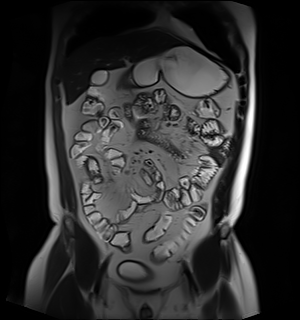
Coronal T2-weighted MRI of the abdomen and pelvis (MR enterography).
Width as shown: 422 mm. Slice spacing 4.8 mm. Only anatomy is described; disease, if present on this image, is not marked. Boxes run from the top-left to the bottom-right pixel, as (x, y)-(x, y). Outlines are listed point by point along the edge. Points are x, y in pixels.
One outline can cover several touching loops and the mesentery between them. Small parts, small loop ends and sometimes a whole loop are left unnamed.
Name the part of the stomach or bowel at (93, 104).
Transverse colon.
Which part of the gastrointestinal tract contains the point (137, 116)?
Small intestine (jejunum and ileum).
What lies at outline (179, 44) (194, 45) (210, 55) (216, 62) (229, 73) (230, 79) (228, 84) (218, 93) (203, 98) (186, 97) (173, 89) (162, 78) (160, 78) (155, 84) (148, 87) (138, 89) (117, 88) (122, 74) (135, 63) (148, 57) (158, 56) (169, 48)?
Stomach.
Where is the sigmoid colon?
Box (109, 230)-(131, 254); outline (162, 214) (169, 214) (172, 216) (172, 220) (169, 226) (164, 234) (155, 241) (144, 243) (142, 241) (144, 232) (151, 227); outline (205, 202) (209, 204) (209, 208) (203, 220) (198, 222) (192, 228) (191, 232) (178, 243) (179, 245) (177, 249) (170, 257) (158, 264) (152, 262) (150, 260) (150, 254) (152, 250) (159, 244) (162, 244) (171, 240) (176, 240) (180, 236) (182, 230) (182, 223) (188, 210) (194, 205) (199, 205).
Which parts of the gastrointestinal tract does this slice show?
This slice shows the stomach on both sides, the small intestine (jejunum and ileum) on both sides, the transverse colon on both sides and the sigmoid colon on both sides.